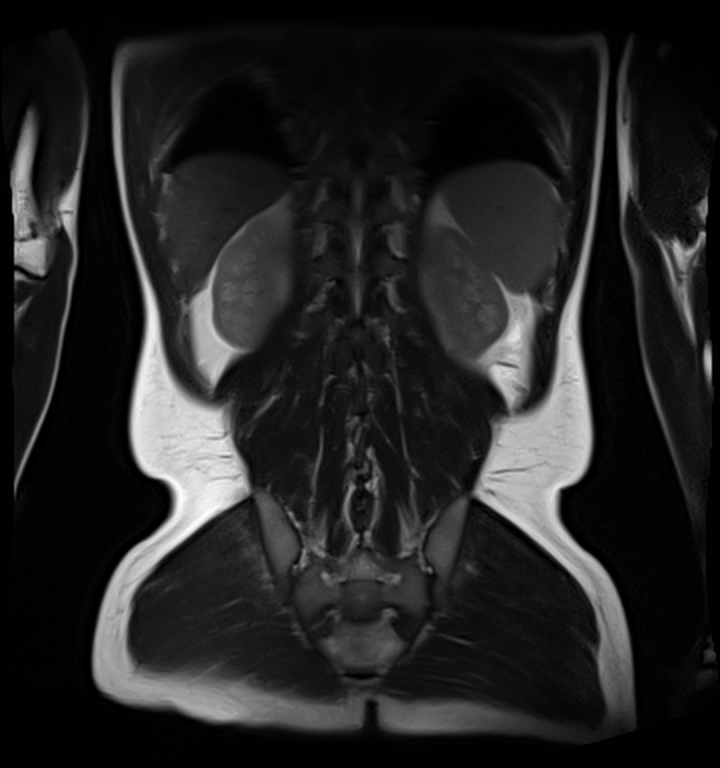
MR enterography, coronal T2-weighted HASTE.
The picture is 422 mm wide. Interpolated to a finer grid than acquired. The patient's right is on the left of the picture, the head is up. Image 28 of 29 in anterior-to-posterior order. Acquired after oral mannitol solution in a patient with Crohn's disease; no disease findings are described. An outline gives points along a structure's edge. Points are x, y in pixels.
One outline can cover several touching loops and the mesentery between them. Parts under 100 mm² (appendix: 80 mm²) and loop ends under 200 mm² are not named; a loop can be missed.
The slice passes through the descending colon on the patient's left.
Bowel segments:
- Descending colon: outline (514, 324) (519, 324) (523, 330) (519, 379) (509, 387) (498, 387) (490, 377) (490, 366) (498, 359) (504, 338)